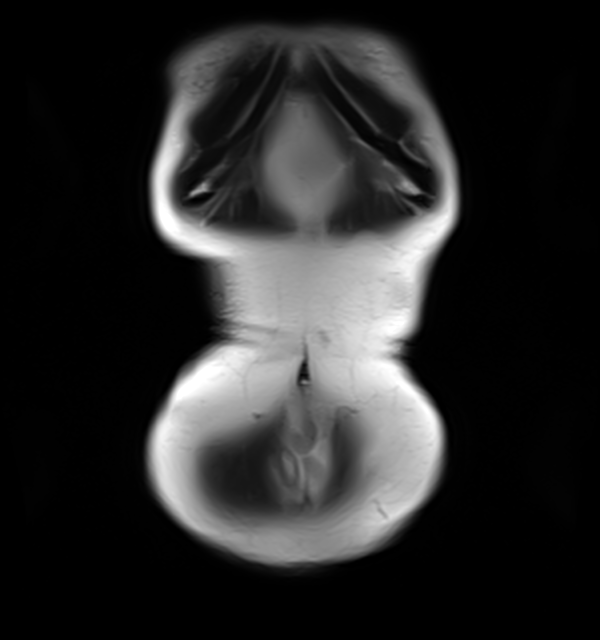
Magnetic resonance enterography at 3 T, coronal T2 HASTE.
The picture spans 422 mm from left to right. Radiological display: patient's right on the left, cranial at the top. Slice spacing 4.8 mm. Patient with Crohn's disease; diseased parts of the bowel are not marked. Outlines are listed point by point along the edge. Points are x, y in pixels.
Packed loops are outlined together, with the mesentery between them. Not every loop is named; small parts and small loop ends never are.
None of the segments from stomach to rectum is seen here.